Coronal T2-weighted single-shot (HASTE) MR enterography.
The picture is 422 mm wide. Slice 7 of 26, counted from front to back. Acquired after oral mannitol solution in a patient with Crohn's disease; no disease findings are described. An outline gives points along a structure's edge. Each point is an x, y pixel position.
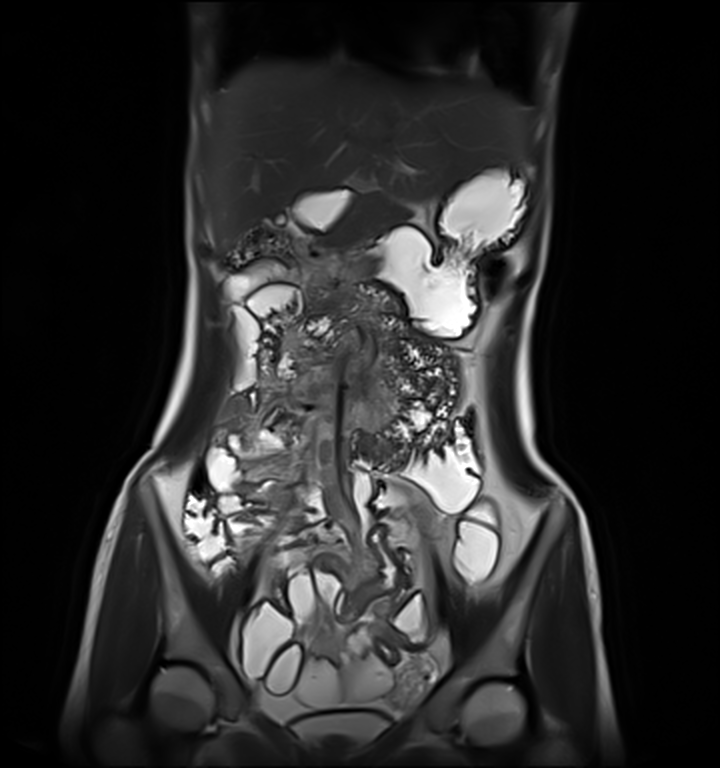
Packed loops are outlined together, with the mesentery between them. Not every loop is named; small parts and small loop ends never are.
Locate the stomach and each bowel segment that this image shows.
Seen on this image: the stomach, the duodenum, the jejunum/ileum on both sides, the cecum on the right side, the ascending colon on the right side, the transverse colon on both sides, the descending colon on the left side and the sigmoid colon.
The stomach appears in 2 parts: outline 338,186 347,186 357,194 357,203 347,217 323,235 300,233 302,226 324,209; outline 498,160 519,166 529,178 531,211 523,233 511,247 496,249 477,262 475,279 481,313 473,329 459,339 430,339 406,315 402,300 374,279 374,262 366,255 366,248 376,236 402,222 417,224 437,242 432,224 444,192 482,164.
Duodenum: outline 310,188 333,191 323,209 298,231 290,221 288,208 300,192.
The jejunum/ileum lies in 2 separate regions: outline 260,256 273,256 291,264 299,287 315,307 332,316 347,316 355,333 333,349 304,347 302,336 295,329 283,334 281,347 297,358 301,375 291,385 264,377 259,382 263,403 249,410 243,431 253,436 268,408 281,402 288,410 301,414 303,443 247,466 245,479 250,482 277,480 265,499 277,512 279,521 273,533 248,541 236,551 228,539 228,522 222,517 220,500 208,483 204,450 208,430 218,421 218,412 232,391 232,374 240,361 230,333 230,304 234,300 222,295 222,284 238,268; outline 368,282 391,290 399,298 403,313 426,338 443,342 459,354 463,399 461,413 451,424 453,437 441,449 430,447 423,457 410,451 401,475 380,471 377,489 369,500 369,513 381,518 389,528 389,545 397,548 403,581 409,586 395,599 381,598 371,629 376,638 392,646 403,644 415,653 405,658 393,689 383,697 346,699 327,709 308,709 291,695 270,695 256,681 270,671 282,646 294,633 294,622 276,613 266,598 272,595 272,576 284,573 276,536 302,525 302,506 294,491 298,484 321,486 329,517 345,528 349,538 347,545 316,545 311,555 337,554 347,567 335,573 350,594 378,575 380,558 364,541 364,532 350,503 346,473 350,434 373,434 392,417 394,392 384,381 380,334 372,312 356,295 358,284, minus the area inside outline 320,606 329,612 333,625 343,630 341,647 335,657 310,653 294,637 296,630 307,624.
The cecum lies at outline 260,598 269,600 276,614 293,622 293,633 281,646 269,671 261,679 246,681 238,671 236,659 238,618.
The ascending colon lies at outline 200,450 205,452 207,483 219,500 223,527 239,564 231,577 223,579 206,579 180,543 182,494 194,473 192,466.
The transverse colon appears in 2 parts: outline 260,226 281,232 285,249 297,271 291,263 279,257 260,255 238,267 224,281 230,271 226,265 228,252; outline 468,404 473,404 479,414 479,451 483,454 485,485 459,515 448,515 438,511 426,497 426,490 406,481 402,472 408,467 406,456 410,452 423,458 430,448 439,452 454,437 454,422 464,417.
The descending colon appears in 2 parts: outline 480,496 487,496 497,504 503,528 499,533 494,533 475,517 468,519 464,515 470,502; outline 500,256 507,256 513,262 513,271 503,295 490,301 486,297 486,276 480,271 480,264 486,258.
The sigmoid colon appears in 3 parts: outline 380,472 397,474 415,486 415,501 403,517 374,517 370,513 370,500 378,489; outline 400,546 405,546 413,554 415,577 419,580 417,587 425,592 433,616 433,639 421,651 410,649 396,630 386,623 412,591 404,581 402,560 396,553; outline 460,518 475,518 489,528 501,544 501,559 495,573 475,587 464,585 450,565 454,524.